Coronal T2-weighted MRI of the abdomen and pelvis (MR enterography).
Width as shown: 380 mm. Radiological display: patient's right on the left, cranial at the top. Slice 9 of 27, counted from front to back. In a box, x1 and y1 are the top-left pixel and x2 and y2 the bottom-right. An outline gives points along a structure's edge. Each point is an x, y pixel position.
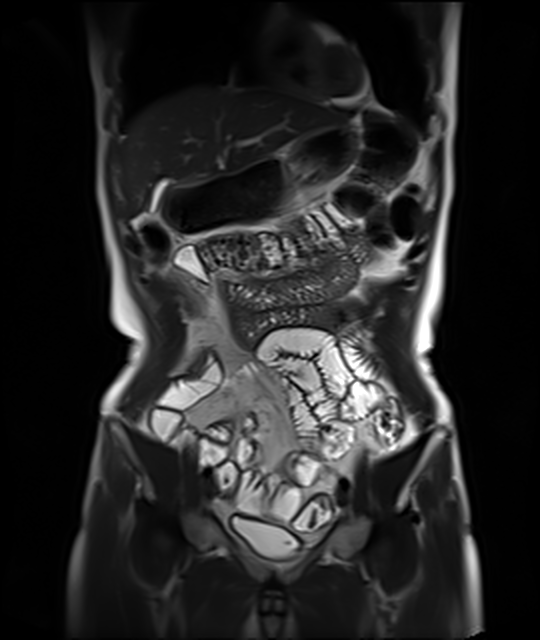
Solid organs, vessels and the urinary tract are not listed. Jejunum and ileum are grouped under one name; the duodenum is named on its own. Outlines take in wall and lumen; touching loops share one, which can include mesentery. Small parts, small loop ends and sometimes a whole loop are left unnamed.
The slice passes through the stomach on both sides of the midline, the small intestine on both sides of the midline, the ascending colon to the right of the midline, the transverse colon on both sides of the midline, the descending colon to the left of the midline and the sigmoid colon.
The stomach lies at outline 330,128 345,128 357,136 353,161 345,171 329,181 311,185 292,183 285,192 279,215 259,225 220,227 195,235 182,235 164,221 160,213 160,198 170,184 197,186 270,156 287,160 298,142.
The small intestine lies at outline 342,190 363,190 374,202 383,200 387,204 387,229 395,245 391,249 378,249 377,259 361,270 361,277 379,286 379,293 365,318 367,339 363,347 375,360 379,372 377,381 385,388 389,399 378,405 371,417 355,424 355,441 351,449 341,459 325,462 317,481 303,488 303,503 289,521 248,515 218,497 214,476 209,469 198,465 193,447 178,451 154,437 146,421 148,412 168,382 183,374 202,348 213,348 223,364 225,383 190,407 185,412 185,421 201,432 208,424 229,418 235,424 229,444 233,448 242,435 242,418 248,412 255,412 257,431 253,437 259,442 268,464 277,464 290,450 298,447 286,392 278,374 273,369 262,367 253,377 236,375 238,368 254,356 236,343 216,282 220,278 237,282 252,276 277,278 289,274 292,270 305,268 318,252 341,246 350,234 365,232 368,214 358,215 353,207 344,207 338,199.
The ascending colon is seen at box x1=140 y1=220 x2=169 y2=263.
The transverse colon lies at outline 366,112 385,114 409,130 419,142 415,163 405,179 385,198 387,203 383,199 374,201 363,189 342,189 337,194 339,203 344,208 353,208 358,216 367,214 361,231 350,233 341,245 318,251 305,267 299,269 238,271 233,267 218,267 209,276 203,315 194,317 184,313 180,307 182,298 170,279 174,252 184,244 195,244 208,236 226,232 269,230 276,234 297,234 304,227 304,214 308,208 331,200 332,192 348,179 362,149 362,118.
The descending colon lies in 2 separate regions: box x1=374 y1=394 x2=407 y2=445; box x1=388 y1=184 x2=421 y2=241.
Sigmoid colon: outline 316,492 329,494 335,508 333,519 317,531 298,533 288,522 300,506.